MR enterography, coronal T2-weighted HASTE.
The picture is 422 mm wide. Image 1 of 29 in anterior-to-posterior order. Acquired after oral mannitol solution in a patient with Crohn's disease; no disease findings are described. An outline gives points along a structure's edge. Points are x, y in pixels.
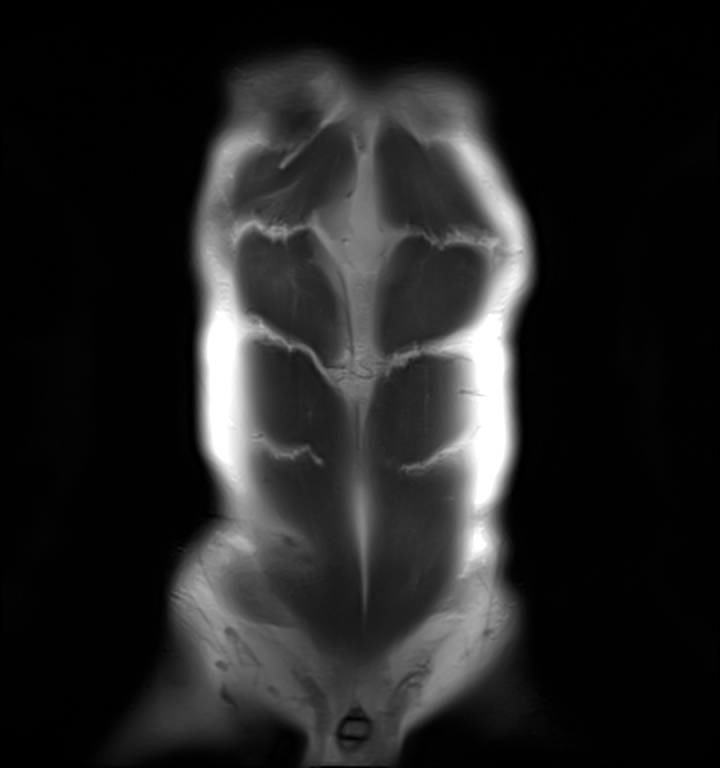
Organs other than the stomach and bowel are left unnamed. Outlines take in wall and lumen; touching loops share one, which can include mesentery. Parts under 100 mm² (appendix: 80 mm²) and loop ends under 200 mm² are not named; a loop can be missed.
This image shows no part of the stomach, small intestine, colon or rectum.